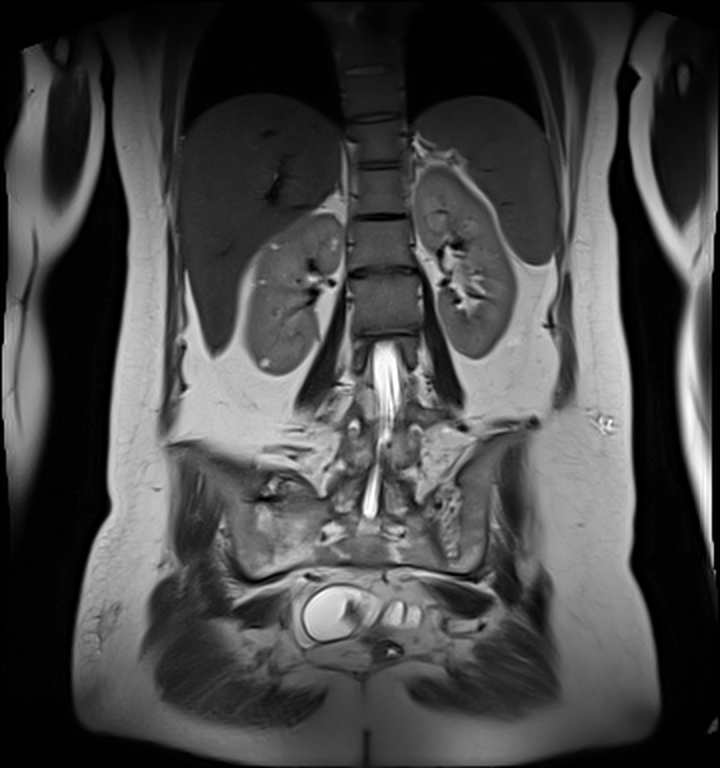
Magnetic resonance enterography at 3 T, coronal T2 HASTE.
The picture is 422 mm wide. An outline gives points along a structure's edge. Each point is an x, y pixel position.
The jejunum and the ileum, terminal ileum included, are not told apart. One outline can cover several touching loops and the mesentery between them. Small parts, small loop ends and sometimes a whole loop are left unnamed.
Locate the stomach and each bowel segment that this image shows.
The slice passes through the sigmoid colon and the rectum.
The sigmoid colon lies at outline (348, 584) (363, 588) (382, 604) (403, 600) (419, 606) (423, 610) (421, 625) (415, 629) (392, 629) (383, 623) (362, 621) (353, 607) (344, 605) (350, 597).
The rectum lies in 2 separate regions: outline (334, 582) (347, 582) (349, 597) (343, 605) (357, 612) (361, 627) (347, 639) (316, 643) (304, 633) (300, 614) (304, 602) (316, 590); outline (372, 624) (381, 626) (388, 640) (401, 644) (403, 655) (397, 659) (374, 661) (370, 653) (372, 646) (362, 641) (362, 632).